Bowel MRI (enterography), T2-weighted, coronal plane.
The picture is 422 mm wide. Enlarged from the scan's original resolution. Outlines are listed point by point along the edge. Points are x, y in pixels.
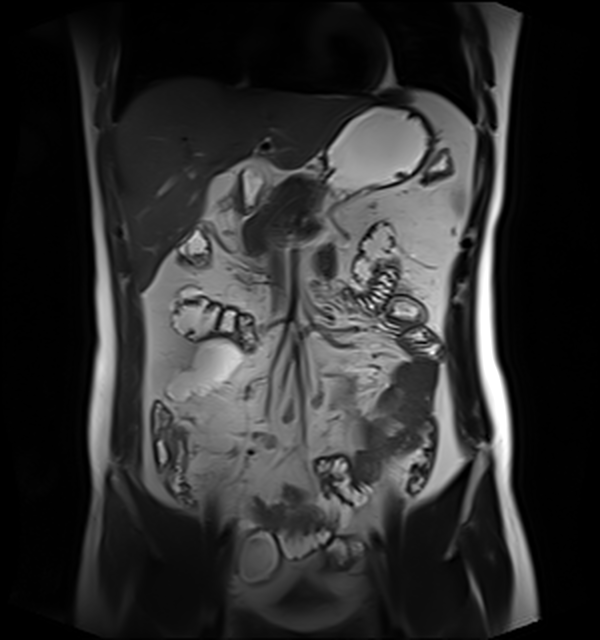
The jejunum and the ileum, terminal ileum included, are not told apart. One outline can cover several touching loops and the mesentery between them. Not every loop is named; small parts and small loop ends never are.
Seen on this image: the stomach on both sides of the midline, the duodenum to the right of the midline, the small intestine on both sides of the midline, the cecum to the right of the midline, the ascending colon to the right of the midline, the transverse colon on both sides of the midline and the sigmoid colon.
The stomach lies in 2 separate regions: outline (234, 188) (237, 197) (249, 208) (249, 215) (243, 219) (232, 215) (226, 207) (228, 192); outline (370, 104) (397, 104) (421, 112) (435, 136) (433, 149) (409, 179) (334, 203) (322, 183) (324, 148) (346, 118).
The duodenum is seen at outline (244, 166) (255, 166) (265, 174) (265, 189) (253, 211) (238, 197) (236, 191) (236, 174).
The small intestine lies in 3 separate regions: outline (170, 424) (183, 426) (187, 432) (185, 481) (191, 486) (191, 495) (195, 500) (193, 507) (178, 503) (164, 487) (162, 472) (170, 463) (170, 450) (164, 430); outline (212, 334) (231, 334) (243, 348) (243, 363) (225, 383) (205, 395) (192, 395) (183, 401) (168, 399) (168, 382) (192, 361) (194, 350); outline (394, 258) (401, 266) (399, 289) (423, 302) (429, 314) (427, 325) (443, 344) (433, 407) (425, 426) (425, 445) (403, 457) (390, 457) (381, 464) (371, 499) (355, 512) (349, 527) (341, 532) (343, 535) (334, 535) (321, 546) (323, 553) (316, 551) (299, 561) (284, 559) (267, 581) (250, 585) (242, 581) (236, 571) (236, 552) (242, 537) (240, 522) (258, 519) (256, 498) (271, 508) (282, 501) (282, 488) (289, 484) (299, 488) (303, 503) (311, 506) (320, 491) (320, 478) (312, 469) (314, 458) (338, 452) (353, 458) (358, 450) (368, 447) (366, 422) (378, 415) (376, 400) (390, 385) (394, 368) (410, 359) (389, 333) (376, 329) (373, 323) (350, 323) (347, 319) (330, 319) (322, 323) (312, 313) (308, 284) (316, 278) (337, 278) (355, 280) (365, 290) (378, 270), not counting the area inside outline (272, 510) (283, 512) (285, 521) (275, 527) (266, 527) (262, 525) (262, 522).
The cecum is seen at outline (158, 428) (163, 430) (169, 450) (169, 463) (163, 468) (161, 475) (152, 451) (152, 430).
The ascending colon lies at outline (154, 400) (163, 402) (171, 412) (171, 421) (165, 429) (150, 429) (150, 408).
Transverse colon, 4 separate parts: outline (186, 284) (199, 286) (210, 298) (217, 298) (222, 304) (253, 308) (257, 333) (263, 342) (261, 355) (251, 359) (244, 357) (242, 344) (231, 333) (212, 333) (199, 341) (182, 341) (172, 335) (166, 318) (170, 304) (178, 299) (178, 292); outline (200, 222) (205, 222) (209, 228) (211, 261) (207, 267) (190, 269) (178, 263) (176, 248); outline (378, 220) (387, 220) (395, 228) (395, 251) (387, 261) (377, 264) (367, 283) (360, 285) (352, 273) (352, 260) (358, 253) (360, 240); outline (440, 148) (447, 148) (451, 154) (453, 175) (431, 185) (420, 185) (420, 176).
Sigmoid colon, 2 separate parts: outline (334, 536) (351, 536) (365, 542) (365, 553) (361, 559) (349, 567) (328, 569) (324, 565) (326, 554) (322, 551) (322, 546); outline (426, 450) (435, 450) (435, 461) (429, 479) (417, 495) (408, 495) (406, 482) (410, 477) (410, 468) (426, 461).